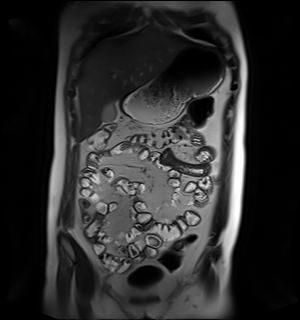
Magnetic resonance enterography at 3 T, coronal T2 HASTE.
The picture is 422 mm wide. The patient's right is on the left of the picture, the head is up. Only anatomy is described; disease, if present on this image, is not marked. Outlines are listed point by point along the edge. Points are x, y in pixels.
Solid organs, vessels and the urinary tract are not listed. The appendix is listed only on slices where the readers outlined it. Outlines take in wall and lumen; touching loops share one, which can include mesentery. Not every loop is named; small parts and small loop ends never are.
The slice passes through the stomach, the small bowel on both sides of the midline, the transverse colon on both sides of the midline and the sigmoid colon.
Stomach and bowel:
- Stomach: outline (195, 43) (211, 47) (217, 52) (222, 60) (223, 69) (221, 81) (213, 91) (191, 99) (178, 115) (161, 122) (139, 122) (121, 111) (119, 103) (127, 93) (155, 78) (171, 62) (180, 50)
- Small bowel: outline (192, 132) (200, 133) (204, 138) (204, 144) (211, 146) (216, 152) (215, 157) (211, 162) (210, 174) (214, 177) (212, 191) (208, 195) (208, 201) (201, 207) (187, 205) (187, 202) (193, 198) (191, 192) (182, 192) (179, 195) (179, 200) (176, 206) (171, 206) (170, 201) (174, 188) (167, 182) (169, 177) (168, 174) (158, 168) (151, 161) (147, 159) (141, 160) (134, 152) (123, 151) (119, 154) (101, 158) (99, 167) (108, 167) (111, 169) (114, 173) (115, 178) (124, 177) (130, 181) (141, 182) (145, 185) (145, 190) (137, 196) (145, 203) (146, 210) (152, 215) (152, 217) (157, 222) (170, 223) (177, 216) (181, 215) (187, 210) (196, 212) (201, 218) (198, 224) (189, 226) (177, 239) (164, 241) (157, 249) (158, 252) (155, 257) (145, 258) (140, 262) (133, 261) (131, 267) (123, 273) (110, 272) (95, 254) (91, 244) (83, 234) (83, 230) (86, 225) (82, 222) (81, 210) (78, 203) (78, 200) (82, 197) (79, 192) (79, 178) (81, 175) (81, 170) (86, 165) (87, 154) (95, 150) (89, 146) (96, 150) (105, 147) (105, 149) (110, 149) (118, 143) (126, 140) (132, 143) (143, 145) (150, 151) (161, 152) (165, 148) (170, 148) (176, 158) (187, 163) (196, 164) (198, 162) (194, 158) (194, 154) (200, 146) (191, 143) (190, 136), minus the area inside outline (101, 174) (107, 179) (107, 181) (117, 192) (127, 195) (132, 200) (129, 217) (134, 222) (127, 231) (118, 233) (119, 239) (108, 235) (103, 229) (103, 227) (109, 223) (105, 218) (106, 215) (115, 211) (118, 204) (116, 201) (105, 202) (95, 191) (95, 186) (101, 183), outline (182, 175) (187, 175) (191, 177) (194, 177) (195, 179) (189, 180) (182, 188) (181, 187) (181, 176), outline (92, 204) (93, 204) (94, 207) (94, 213) (92, 216) (91, 216) (86, 209) (87, 209), outline (145, 232) (146, 232) (146, 233) (143, 236) (143, 237) (142, 238) (138, 238) (138, 237) (139, 236) (140, 236) (143, 233) (144, 233), outline (120, 240) (123, 240) (125, 243) (124, 244) (122, 244) (121, 243) (121, 241) and outline (110, 243) (113, 243) (115, 245) (115, 250) (117, 254) (112, 254) (107, 251) (107, 245)
- Transverse colon: outline (107, 123) (116, 123) (117, 128) (109, 137) (104, 147) (96, 149) (89, 143) (88, 139) (92, 134); outline (208, 94) (211, 95) (214, 99) (213, 114) (207, 119) (204, 126) (190, 129) (188, 133) (177, 142) (170, 143) (162, 148) (156, 148) (126, 139) (126, 137) (134, 134) (144, 133) (158, 128) (166, 128) (170, 124) (171, 120) (177, 118) (180, 114) (181, 115) (185, 112) (186, 106) (191, 100)
- Sigmoid colon: outline (144, 265) (152, 265) (160, 268) (163, 271) (162, 278) (146, 288) (137, 288) (129, 285) (127, 281) (128, 275) (138, 267); outline (191, 233) (195, 233) (197, 235) (197, 239) (182, 249) (182, 258) (179, 267) (174, 271) (170, 272) (158, 261) (158, 258) (161, 253) (167, 249) (175, 241) (181, 239)